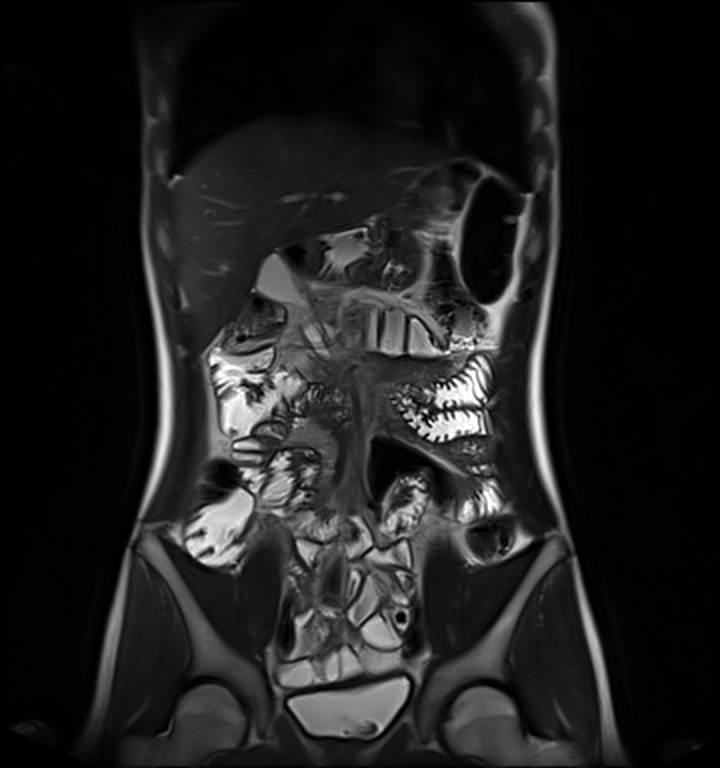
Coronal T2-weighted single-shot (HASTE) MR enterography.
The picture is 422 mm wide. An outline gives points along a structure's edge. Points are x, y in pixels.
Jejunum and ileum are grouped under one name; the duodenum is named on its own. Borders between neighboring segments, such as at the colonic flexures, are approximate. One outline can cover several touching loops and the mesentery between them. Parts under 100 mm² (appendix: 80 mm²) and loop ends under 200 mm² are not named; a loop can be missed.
Seen on this image: the stomach on both sides, the small intestine on both sides, the cecum on the right side, the ascending colon on the right side, the transverse colon on both sides, the descending colon on the left side and the sigmoid colon.
{"stomach": "outline 414,192 423,194 425,205 417,231 411,236 423,246 421,275 411,287 394,291 363,283 306,279 284,263 282,250 288,244 336,228 375,226 380,218 399,212", "small intestine": "outline 442,348 452,358 474,348 491,350 491,457 505,505 501,513 482,517 471,525 460,525 432,509 411,534 415,574 413,621 405,636 405,659 399,669 335,685 284,689 276,683 274,672 294,641 292,616 296,608 300,604 320,607 324,582 336,566 343,570 337,582 341,608 348,566 334,545 323,554 309,587 299,597 290,591 286,583 286,570 292,559 290,528 285,521 268,517 254,494 240,483 238,468 230,457 230,442 251,436 258,422 271,420 276,406 293,396 304,382 321,382 329,374 329,379 345,390 351,408 347,439 338,443 321,419 310,417 289,432 283,445 305,444 321,454 323,469 317,482 321,505 342,516 359,514 373,530 375,541 383,546 388,540 378,531 378,520 388,505 386,492 396,476 423,476 427,495 445,510 458,493 454,475 458,472 431,447 384,429 388,422 402,421 390,405 390,392 402,382 426,380 384,379 370,356 377,352 386,360 392,354 435,360 444,355, minus the area inside outline 340,618 345,624 345,629 343,630 343,637 341,639 336,639 336,636 334,635 334,628 340,621", "cecum": "outline 182,528 206,536 243,534 245,549 239,563 233,569 202,565 184,551", "ascending colon": "outline 220,456 235,466 239,483 255,498 249,527 239,535 206,535 182,527 184,518 204,499 208,464", "transverse colon": "outline 254,292 287,308 287,323 273,342 276,354 282,348 308,347 300,328 310,318 343,326 348,310 391,306 419,320 435,336 443,355 418,359 392,353 384,357 349,339 338,339 329,346 331,357 325,379 304,381 293,395 275,406 271,417 258,421 249,435 232,439 218,427 206,354; outline 456,162 469,162 481,172 479,183 467,190 463,213 447,224 443,236 451,248 453,269 465,295 485,312 483,335 467,353 446,351 448,326 436,323 434,312 426,303 430,256 414,237 426,205 426,174", "descending colon": "outline 486,176 501,180 523,196 525,207 517,218 509,287 499,299 476,305 462,279 460,234 472,192", "sigmoid colon": "outline 378,434 397,438 418,452 435,456 457,484 451,501 445,507 438,507 426,491 423,475 398,473 383,496 381,517 374,519 368,507 368,502 374,497 368,479 368,462 370,442; outline 502,514 513,516 517,522 513,547 497,559 476,561 466,545 468,528 480,520"}